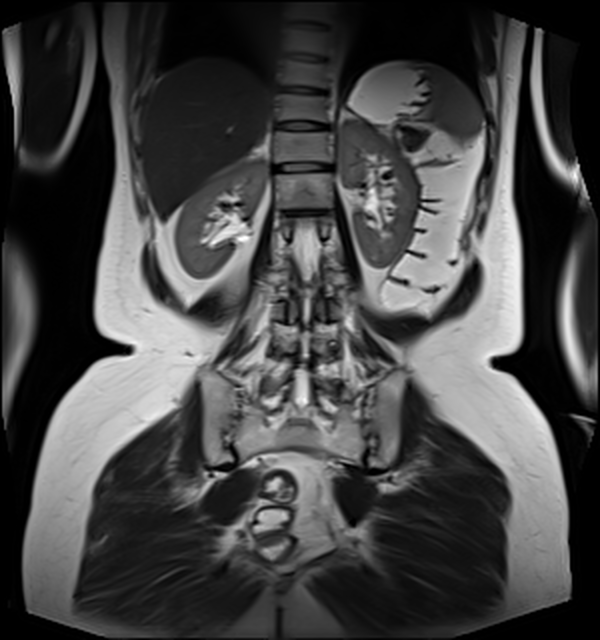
MR enterography, coronal T2-weighted HASTE.
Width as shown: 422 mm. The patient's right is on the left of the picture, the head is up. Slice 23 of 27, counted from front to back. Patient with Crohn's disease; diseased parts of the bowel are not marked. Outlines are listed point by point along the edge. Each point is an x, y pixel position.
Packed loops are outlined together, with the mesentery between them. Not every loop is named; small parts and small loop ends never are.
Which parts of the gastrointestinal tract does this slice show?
The slice passes through the stomach on the left side, the descending colon on the left side and the rectum.
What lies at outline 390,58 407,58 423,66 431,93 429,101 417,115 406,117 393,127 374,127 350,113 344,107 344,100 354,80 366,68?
Stomach.
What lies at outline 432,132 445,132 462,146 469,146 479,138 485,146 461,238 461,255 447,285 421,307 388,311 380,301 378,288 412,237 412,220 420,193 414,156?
Descending colon.
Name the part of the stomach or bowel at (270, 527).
Rectum.